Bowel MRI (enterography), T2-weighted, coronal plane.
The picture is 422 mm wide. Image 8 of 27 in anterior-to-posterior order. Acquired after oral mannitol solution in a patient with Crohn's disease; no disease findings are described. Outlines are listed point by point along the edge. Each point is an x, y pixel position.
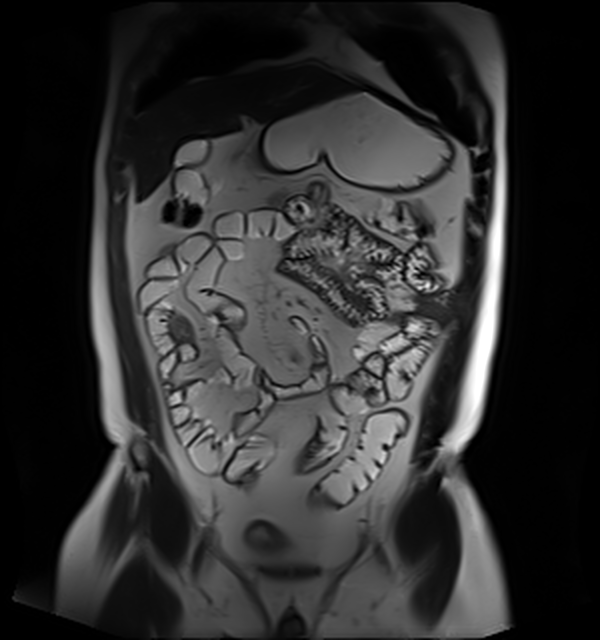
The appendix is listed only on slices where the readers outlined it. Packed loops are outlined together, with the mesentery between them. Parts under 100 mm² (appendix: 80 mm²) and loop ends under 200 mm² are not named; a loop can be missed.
Gastrointestinal tract on this slice:
- Stomach: outline (352, 90) (383, 94) (423, 116) (455, 148) (449, 169) (437, 181) (421, 189) (409, 193) (386, 193) (346, 183) (323, 161) (293, 175) (270, 173) (262, 167) (258, 159) (258, 138) (272, 120) (321, 106)
- Small intestine: outline (312, 180) (325, 182) (334, 204) (357, 218) (368, 232) (393, 244) (398, 250) (405, 252) (416, 242) (431, 246) (439, 262) (435, 273) (441, 274) (451, 288) (449, 319) (437, 336) (431, 355) (413, 380) (411, 393) (403, 401) (388, 401) (361, 415) (344, 419) (332, 411) (325, 389) (305, 397) (278, 399) (257, 428) (259, 433) (246, 439) (231, 454) (223, 477) (200, 473) (190, 463) (168, 421) (162, 386) (156, 375) (158, 356) (146, 335) (144, 318) (136, 303) (136, 292) (146, 279) (144, 268) (156, 259) (160, 246) (177, 244) (194, 232) (211, 234) (216, 216) (232, 210) (247, 212) (254, 208) (269, 208) (268, 196) (272, 192) (281, 192) (287, 186) (290, 194) (299, 194), not counting the area inside outline (318, 216) (321, 216) (323, 218) (323, 227) (318, 227) (313, 231) (310, 231) (309, 229) (306, 229) (304, 227) (306, 224) (313, 222), outline (246, 238) (275, 240) (281, 246) (275, 273) (313, 292) (352, 328) (361, 328) (351, 346) (351, 355) (359, 365) (341, 381) (332, 373) (326, 344) (319, 335) (310, 331) (308, 322) (301, 315) (287, 318) (294, 330) (307, 336) (311, 354) (307, 375) (297, 383) (276, 383) (255, 359) (236, 345) (236, 332) (248, 323) (246, 306) (216, 291) (214, 286) (226, 262) (237, 262) (246, 255), outline (320, 258) (331, 258) (335, 265) (326, 265) (320, 261), outline (184, 276) (187, 276) (185, 297) (215, 324) (209, 333) (219, 344) (223, 367) (209, 379) (196, 377) (174, 383) (172, 376) (176, 368) (180, 364) (195, 362) (200, 357) (200, 348) (194, 341) (194, 328) (190, 320) (178, 313) (168, 299) (180, 287) and outline (212, 382) (231, 386) (234, 390) (257, 388) (255, 405) (236, 411) (231, 418) (229, 431) (223, 435) (218, 435) (214, 424) (209, 419) (202, 419) (200, 410) (188, 403)
- Transverse colon: outline (178, 168) (199, 170) (209, 186) (209, 195) (203, 204) (203, 217) (195, 227) (170, 225) (164, 223) (160, 217) (162, 206) (170, 197) (170, 180); outline (382, 196) (408, 202) (412, 198) (423, 198) (437, 222) (435, 237) (406, 239) (370, 225) (364, 216)
- Sigmoid colon: outline (258, 434) (273, 436) (277, 440) (277, 453) (259, 470) (261, 477) (247, 489) (228, 483) (224, 479) (224, 470) (232, 454) (246, 440); outline (324, 412) (333, 412) (347, 422) (347, 441) (341, 451) (323, 467) (300, 475) (294, 471) (296, 458) (312, 437) (316, 429) (316, 418); outline (388, 406) (403, 408) (411, 416) (411, 427) (405, 437) (397, 440) (379, 477) (341, 509) (310, 507) (306, 503) (310, 488) (354, 451) (364, 418)